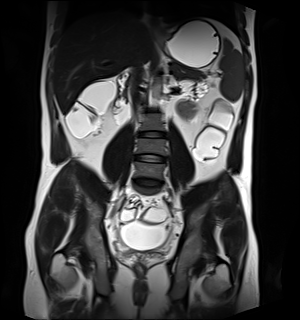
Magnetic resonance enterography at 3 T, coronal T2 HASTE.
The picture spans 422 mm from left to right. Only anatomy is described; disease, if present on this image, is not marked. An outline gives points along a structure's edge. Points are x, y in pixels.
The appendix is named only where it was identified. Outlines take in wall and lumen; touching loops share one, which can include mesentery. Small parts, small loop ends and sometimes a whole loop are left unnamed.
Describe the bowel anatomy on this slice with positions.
The stomach lies at outline (192, 18) (205, 19) (210, 22) (220, 34) (221, 46) (219, 54) (209, 65) (197, 69) (184, 66) (179, 62) (171, 59) (163, 52) (163, 42) (167, 38) (169, 38) (172, 35) (171, 33) (180, 25).
Duodenum: outline (127, 70) (129, 70) (129, 79) (126, 99) (128, 99) (131, 108) (131, 115) (127, 121) (117, 125) (112, 121) (112, 105) (118, 91) (116, 78) (120, 73).
Jejunum/ileum, 2 separate parts: outline (125, 186) (128, 186) (136, 192) (137, 195) (139, 196) (139, 203) (143, 208) (143, 210) (137, 217) (135, 217) (132, 221) (127, 223) (122, 222) (119, 219) (119, 211) (126, 200) (122, 194) (122, 189); outline (165, 72) (173, 72) (179, 80) (202, 76) (200, 80) (208, 84) (210, 87) (209, 91) (203, 97) (194, 102) (186, 99) (178, 99) (161, 104) (159, 101) (169, 96) (168, 94) (163, 93) (162, 90) (163, 76).
The ascending colon lies at outline (98, 80) (113, 81) (117, 86) (116, 94) (108, 103) (106, 112) (102, 116) (100, 126) (83, 139) (76, 139) (71, 135) (70, 131) (67, 128) (64, 117) (67, 115) (75, 98) (81, 91) (87, 85).
The descending colon is seen at outline (216, 98) (223, 98) (233, 106) (235, 112) (234, 120) (217, 158) (202, 158) (200, 161) (197, 161) (194, 160) (190, 151) (193, 147) (195, 137) (206, 124) (211, 104).
The sigmoid colon appears in 2 parts: outline (151, 205) (163, 207) (169, 217) (161, 224) (143, 223) (140, 221) (139, 216) (147, 207); outline (202, 159) (215, 159) (215, 160) (212, 162) (206, 163) (201, 161).
Rectum: outline (137, 262) (142, 263) (147, 267) (147, 272) (143, 276) (139, 276) (133, 269) (133, 265).